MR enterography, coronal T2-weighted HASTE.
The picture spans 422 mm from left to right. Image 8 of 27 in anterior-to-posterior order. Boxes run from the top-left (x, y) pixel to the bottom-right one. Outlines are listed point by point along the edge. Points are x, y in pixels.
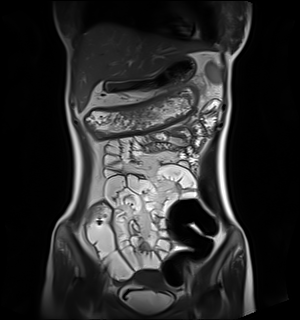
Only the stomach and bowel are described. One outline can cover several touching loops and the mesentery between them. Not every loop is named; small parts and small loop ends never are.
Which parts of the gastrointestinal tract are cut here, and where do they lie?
Seen on this image: the stomach on both sides of the midline, the small intestine on both sides of the midline, the transverse colon on both sides of the midline, the descending colon on the patient's left and the sigmoid colon.
Stomach: outline 183,56 193,58 197,66 193,76 182,84 147,91 124,93 109,93 102,89 104,81 108,79 117,81 139,81 149,79.
The small intestine is seen at outline 213,98 219,99 220,104 213,131 206,139 199,152 196,177 197,195 195,198 183,198 180,196 169,207 167,212 167,230 174,246 173,249 169,252 166,258 161,263 160,267 157,269 141,269 134,271 131,277 127,279 111,278 102,264 102,260 97,255 95,249 85,241 83,228 90,207 104,197 103,186 106,179 102,172 104,146 110,139 119,138 134,133 148,133 159,130 178,130 189,124 202,107, minus the area inside outline 163,151 176,153 177,160 175,162 161,161 156,171 156,178 159,181 167,180 173,182 176,189 168,189 166,191 167,195 161,204 161,208 158,210 156,208 156,202 154,199 155,195 157,193 157,185 149,180 142,173 123,172 123,168 124,164 129,163 133,163 137,166 140,166 142,164 142,162 140,160 141,156 146,154 155,154, outline 122,206 128,207 131,210 133,215 136,215 143,207 149,213 150,231 154,231 157,234 157,239 155,243 150,244 146,241 141,234 140,225 135,218 133,217 129,219 126,227 125,222 128,217 127,213 121,207 and outline 113,216 114,218 113,221 117,225 118,225 122,230 122,235 117,238 118,251 116,248 117,242 116,241 116,234 113,227.
The transverse colon is seen at outline 188,85 194,85 199,90 199,97 196,106 197,110 191,116 164,129 148,132 134,132 131,134 98,141 93,138 83,122 83,117 94,107 131,105 145,102 162,93 179,90.
The descending colon occupies box (199, 139) to (223, 211).
The sigmoid colon occupies outline 184,199 196,199 202,208 214,219 218,227 218,231 214,235 202,234 213,240 214,245 211,252 200,264 188,262 182,271 183,283 180,286 174,287 168,284 164,278 161,271 162,263 176,251 194,249 189,246 178,244 168,230 168,212 170,207 176,201, minus the area inside outline 191,223 193,223 199,229 200,229 202,233 199,232 194,228 193,228 190,225.